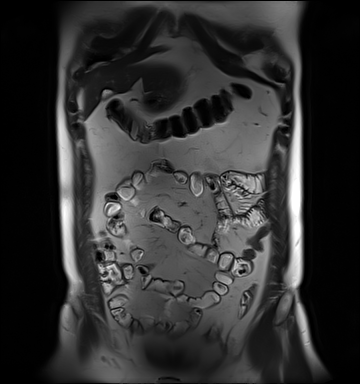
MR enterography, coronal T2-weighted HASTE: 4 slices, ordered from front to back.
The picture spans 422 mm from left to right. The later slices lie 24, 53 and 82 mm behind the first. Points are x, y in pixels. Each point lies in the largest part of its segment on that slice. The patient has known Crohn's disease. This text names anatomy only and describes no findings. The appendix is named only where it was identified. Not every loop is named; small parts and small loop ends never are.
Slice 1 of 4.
Stomach (155, 102), small intestine (117, 206), cecum (111, 279), ascending colon (104, 251), transverse colon (205, 113), descending colon (247, 298), sigmoid colon (215, 331).
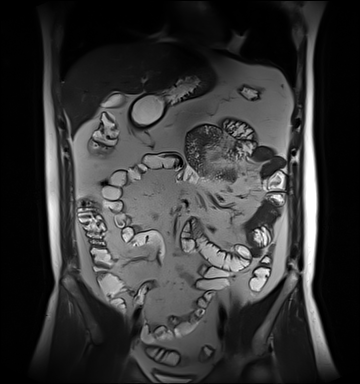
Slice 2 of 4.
Stomach (147, 110), small intestine (278, 197), cecum (110, 285), ascending colon (89, 212), transverse colon (107, 124), descending colon (260, 275), sigmoid colon (170, 357).
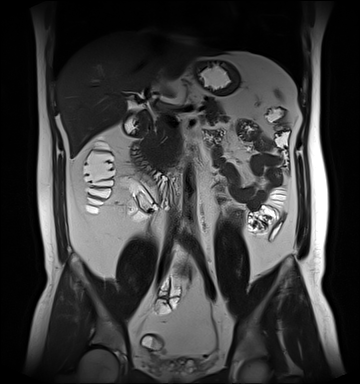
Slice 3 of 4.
Stomach (221, 78), duodenum (168, 184), small intestine (270, 212), ascending colon (98, 170), descending colon (277, 115), sigmoid colon (152, 342).
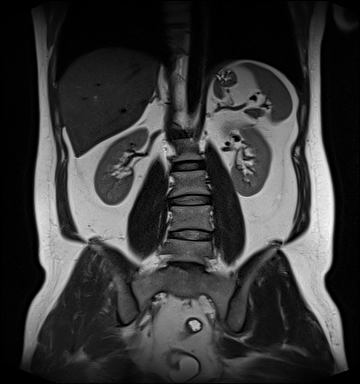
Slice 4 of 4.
Stomach (226, 77), rectum (184, 366).
Course from stomach to rectum: stomach (slices 1, 2, 3 and 4); duodenum (slice 3); small intestine (slices 1, 2 and 3); cecum (slices 1 and 2); ascending colon (slices 1, 2 and 3); transverse colon (slices 1 and 2); descending colon (slices 1, 2 and 3); sigmoid colon (slices 1, 2 and 3); rectum (slice 4).